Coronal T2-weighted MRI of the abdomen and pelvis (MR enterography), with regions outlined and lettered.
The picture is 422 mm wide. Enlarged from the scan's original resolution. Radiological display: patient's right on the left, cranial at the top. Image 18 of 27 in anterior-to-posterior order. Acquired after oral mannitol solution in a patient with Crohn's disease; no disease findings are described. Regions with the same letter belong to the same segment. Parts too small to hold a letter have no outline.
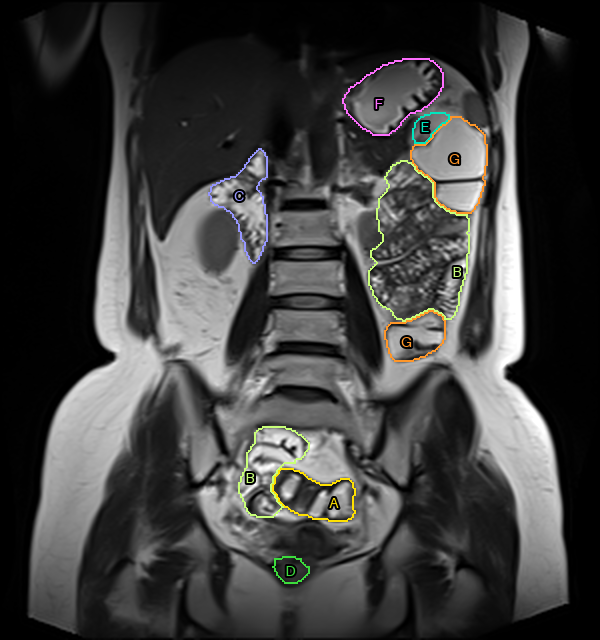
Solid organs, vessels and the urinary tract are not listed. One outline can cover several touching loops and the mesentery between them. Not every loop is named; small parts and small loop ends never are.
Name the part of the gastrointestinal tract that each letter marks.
A: sigmoid colon
B: small bowel
C: duodenum
D: rectum
E: transverse colon
F: stomach
G: descending colon